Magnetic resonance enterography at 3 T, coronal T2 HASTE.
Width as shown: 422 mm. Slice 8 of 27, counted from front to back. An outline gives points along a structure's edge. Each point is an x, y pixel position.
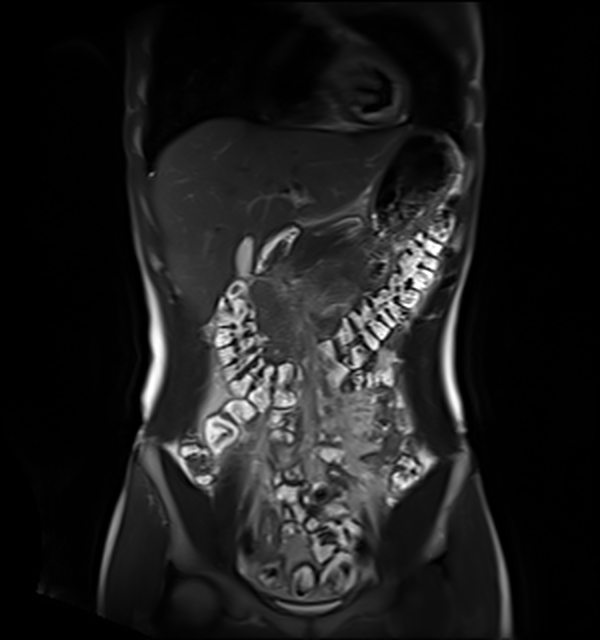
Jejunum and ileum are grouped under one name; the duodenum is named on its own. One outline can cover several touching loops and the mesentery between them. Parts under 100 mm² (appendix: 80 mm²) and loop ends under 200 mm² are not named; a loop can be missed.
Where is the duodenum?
Outline (286, 222) (299, 222) (301, 237) (291, 246) (283, 261) (276, 263) (265, 275) (254, 275) (252, 264) (260, 244).
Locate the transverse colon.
Outline (240, 276) (251, 278) (245, 299) (259, 322) (263, 337) (269, 340) (263, 350) (265, 359) (270, 362) (299, 360) (305, 366) (303, 379) (293, 382) (293, 387) (301, 390) (299, 401) (293, 407) (272, 407) (267, 413) (256, 411) (254, 402) (245, 395) (230, 395) (220, 375) (216, 354) (210, 349) (216, 317) (212, 306) (224, 293) (226, 282); outline (448, 196) (455, 196) (455, 227) (449, 243) (441, 252) (437, 273) (425, 288) (419, 303) (395, 328) (387, 345) (370, 355) (345, 387) (326, 387) (324, 366) (318, 351) (320, 338) (329, 336) (342, 312) (357, 304) (366, 288) (380, 281) (382, 272) (394, 259) (392, 248) (414, 232) (423, 230).
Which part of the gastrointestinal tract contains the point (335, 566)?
Sigmoid colon.
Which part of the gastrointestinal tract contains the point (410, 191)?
Stomach.
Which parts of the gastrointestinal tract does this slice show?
The slice passes through the stomach, the duodenum, the small intestine on both sides of the midline, the ascending colon to the right of the midline, the transverse colon on both sides of the midline and the sigmoid colon.